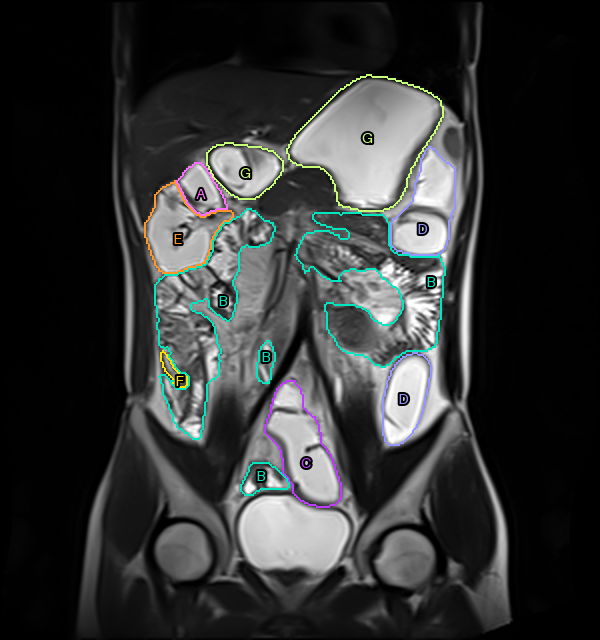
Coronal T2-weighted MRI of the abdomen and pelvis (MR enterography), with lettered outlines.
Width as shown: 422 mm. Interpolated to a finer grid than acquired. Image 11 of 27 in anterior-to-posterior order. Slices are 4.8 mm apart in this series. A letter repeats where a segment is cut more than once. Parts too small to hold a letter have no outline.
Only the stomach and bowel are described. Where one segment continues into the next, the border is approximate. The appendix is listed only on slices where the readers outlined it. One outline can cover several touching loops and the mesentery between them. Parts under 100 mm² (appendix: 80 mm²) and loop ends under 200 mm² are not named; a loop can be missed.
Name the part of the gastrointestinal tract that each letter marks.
A: ascending colon
B: small intestine (jejunum and ileum)
C: sigmoid colon
D: descending colon
E: transverse colon
F: appendix
G: stomach